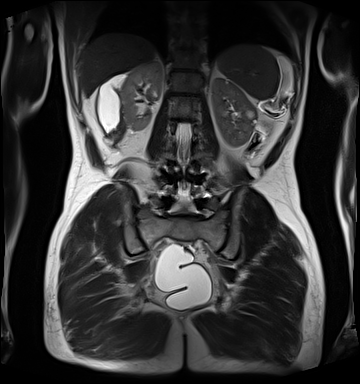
Coronal T2-weighted single-shot (HASTE) MR enterography.
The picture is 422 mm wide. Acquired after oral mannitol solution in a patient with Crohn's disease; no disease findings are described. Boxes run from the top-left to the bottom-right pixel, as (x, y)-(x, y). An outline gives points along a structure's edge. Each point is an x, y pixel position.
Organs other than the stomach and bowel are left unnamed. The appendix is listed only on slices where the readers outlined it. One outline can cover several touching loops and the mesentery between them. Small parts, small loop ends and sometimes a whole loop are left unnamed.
Seen on this image: the ascending colon on the patient's right, the descending colon on the patient's left, the sigmoid colon and the rectum.
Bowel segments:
- Ascending colon: box (95, 74)-(125, 147)
- Descending colon: outline (257, 124) (267, 126) (269, 134) (257, 154) (252, 158) (247, 158) (244, 154) (244, 150) (248, 145) (251, 135); outline (277, 53) (285, 55) (291, 62) (295, 92) (288, 103) (286, 110) (277, 118) (272, 118) (257, 108) (257, 103) (272, 97) (280, 88) (280, 68) (275, 58)
- Sigmoid colon: outline (171, 243) (179, 243) (185, 246) (192, 247) (194, 250) (193, 252) (194, 256) (182, 251) (177, 251) (176, 250) (164, 251) (158, 256) (160, 252) (167, 245)
- Rectum: box (153, 251)-(212, 311)